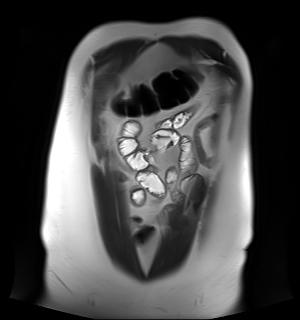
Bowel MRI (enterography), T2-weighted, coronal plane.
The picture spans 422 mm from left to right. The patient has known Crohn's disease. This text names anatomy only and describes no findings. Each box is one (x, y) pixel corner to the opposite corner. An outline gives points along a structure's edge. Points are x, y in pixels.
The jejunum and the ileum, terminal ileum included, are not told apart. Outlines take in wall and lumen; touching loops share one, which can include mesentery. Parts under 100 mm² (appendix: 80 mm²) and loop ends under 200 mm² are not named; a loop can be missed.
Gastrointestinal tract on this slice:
- Small bowel: outline 192,105 197,105 197,110 183,126 176,130 181,135 188,136 193,140 196,126 202,121 204,122 203,126 198,131 198,135 205,154 206,162 200,162 196,150 194,148 192,150 197,162 195,172 202,176 204,180 204,187 196,195 190,198 181,210 169,217 161,214 164,206 173,202 168,191 162,200 157,199 146,191 146,198 144,203 140,206 134,205 130,198 130,193 132,190 140,188 141,186 135,179 137,172 125,162 118,151 117,139 120,136 123,124 129,120 139,122 141,125 141,131 136,137 139,147 150,151 151,155 154,158 153,164 156,167 156,173 163,181 165,172 170,166 174,166 178,168 180,148 177,144 171,145 162,151 158,150 151,143 150,136 156,129 156,124 158,122 171,117
- Transverse colon: outline 175,68 190,72 197,72 202,75 202,79 197,82 198,91 187,102 167,110 161,110 149,116 119,117 114,114 110,104 118,94 122,92 122,97 128,99 133,87 141,83 147,85 151,89 151,81 155,76 163,71 171,71
- Sigmoid colon: box (135, 225) to (155, 243)